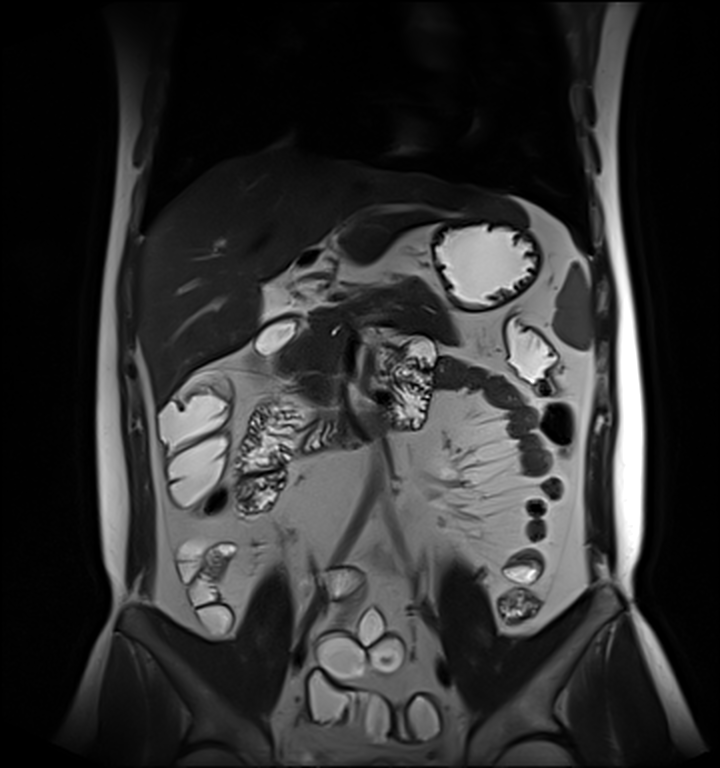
Magnetic resonance enterography at 3 T, coronal T2 HASTE.
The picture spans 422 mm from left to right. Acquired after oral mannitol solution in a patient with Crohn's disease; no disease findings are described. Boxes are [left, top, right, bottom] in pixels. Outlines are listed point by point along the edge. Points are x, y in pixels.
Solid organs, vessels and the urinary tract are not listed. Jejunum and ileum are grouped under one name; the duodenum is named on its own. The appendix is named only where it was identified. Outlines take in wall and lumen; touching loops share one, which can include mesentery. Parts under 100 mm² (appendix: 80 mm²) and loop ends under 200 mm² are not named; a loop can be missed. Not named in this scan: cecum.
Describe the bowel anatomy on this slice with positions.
The slice passes through the stomach on both sides, the duodenum on both sides, the small intestine on both sides, the ascending colon on the right side, the descending colon on the left side and the sigmoid colon.
The stomach lies in 2 separate regions: box [254, 314, 307, 355]; box [430, 220, 543, 313].
The duodenum lies in 2 separate regions: box [300, 414, 353, 455]; outline 416,334 435,342 437,363 429,367 415,363 399,366 393,374 397,385 389,402 395,410 399,427 370,431 364,423 364,416 372,410 383,410 390,399 380,373 388,351 386,346.
The small intestine appears in 5 parts: box [174, 540, 237, 639]; box [232, 398, 311, 519]; box [314, 564, 407, 685]; outline 438,354 505,376 537,410 537,433 553,456 549,473 563,482 563,495 557,501 547,502 547,535 541,541 532,543 526,537 528,516 524,504 530,498 542,497 542,480 520,473 518,448 516,442 506,435 506,420 501,409 492,407 479,391 436,389 429,400 427,419 421,429 416,431 398,423 396,410 390,405 398,385 394,374 402,364 433,368 438,363; box [502, 546, 545, 585].
The ascending colon is seen at box [154, 370, 233, 517].
Descending colon, 2 separate parts: box [496, 588, 543, 625]; outline 516,308 523,321 535,326 559,354 559,361 551,372 559,395 551,399 567,402 575,414 575,435 567,457 558,453 558,448 540,429 542,408 550,398 538,397 506,363 502,322 508,312.
The sigmoid colon lies at outline 316,666 323,668 336,686 381,694 396,708 401,708 416,692 429,692 443,716 441,733 411,745 393,737 378,743 357,719 348,717 343,723 329,725 312,723 306,711 304,680.